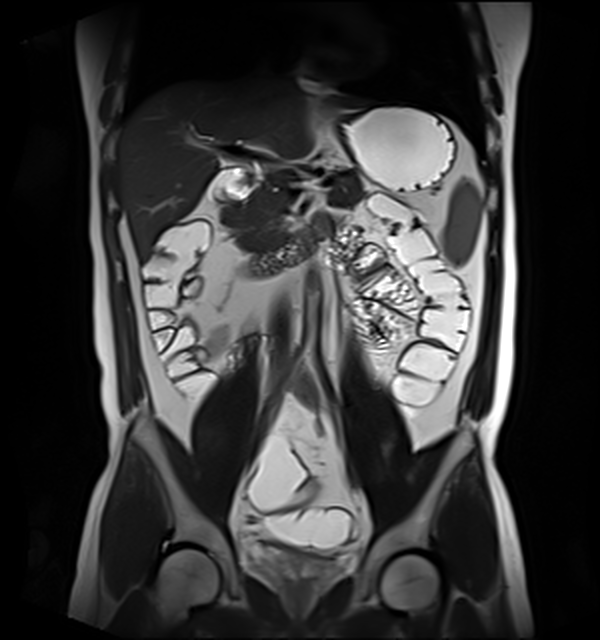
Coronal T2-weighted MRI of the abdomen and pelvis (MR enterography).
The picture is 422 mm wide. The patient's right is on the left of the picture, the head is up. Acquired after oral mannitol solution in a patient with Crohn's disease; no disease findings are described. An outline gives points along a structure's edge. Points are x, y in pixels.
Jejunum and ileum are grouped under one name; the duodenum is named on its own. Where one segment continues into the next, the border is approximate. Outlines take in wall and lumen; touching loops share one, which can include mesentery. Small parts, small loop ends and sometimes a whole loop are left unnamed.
Seen on this image: the stomach on the left side, the duodenum on both sides, the small intestine on both sides, the cecum on the right side, the ascending colon on the right side, the transverse colon on the left side, the descending colon on the left side, the sigmoid colon on both sides and the rectum.
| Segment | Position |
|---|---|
| stomach | outline 378,104 417,106 447,122 457,142 457,155 453,167 439,183 411,193 390,193 368,181 348,157 336,137 334,126 338,118 |
| duodenum | outline 224,166 245,166 255,174 259,183 249,199 241,203 214,203 206,197 206,184; outline 318,212 325,212 334,218 343,216 349,224 349,235 333,265 328,265 322,252 316,251 299,265 286,267 263,279 244,275 238,269 242,262 247,264 256,252 277,248 288,238 307,230 |
| small intestine | outline 178,314 189,314 195,320 197,345 205,352 207,365 219,372 201,388 199,395 192,395 191,399 178,395 166,379 150,339 150,332 169,330 179,324; outline 198,272 205,276 203,293 197,299 186,299 182,293 182,284 190,274; outline 248,334 263,334 267,339 259,347 250,349 237,367 228,369 228,350 234,342; outline 350,224 361,226 365,239 379,244 387,252 389,261 411,284 419,300 419,315 409,335 381,357 370,355 356,337 348,309 356,294 350,278 334,267 350,235 |
| cecum | outline 148,310 173,310 177,319 165,329 152,329 144,319 144,312 |
| ascending colon | outline 194,218 211,220 215,231 209,249 199,252 201,259 197,269 181,280 181,305 175,309 142,311 142,266 160,241 160,234 |
| transverse colon | outline 378,190 407,202 413,208 411,213 389,227 384,225 366,209 366,198 |
| descending colon | outline 414,208 421,212 423,223 433,236 445,267 465,286 471,304 471,325 457,365 437,399 432,399 415,421 408,421 402,406 392,399 388,382 396,373 396,362 402,350 418,337 416,322 424,298 388,249 386,236 390,226 403,220 |
| sigmoid colon | outline 270,432 281,432 289,440 311,474 293,490 287,507 297,510 313,504 347,508 355,516 357,537 353,541 322,551 290,545 268,529 266,518 246,499 244,486 256,467 256,454 |
| rectum | outline 308,476 319,478 319,495 313,503 297,509 288,507 294,497 294,490 |